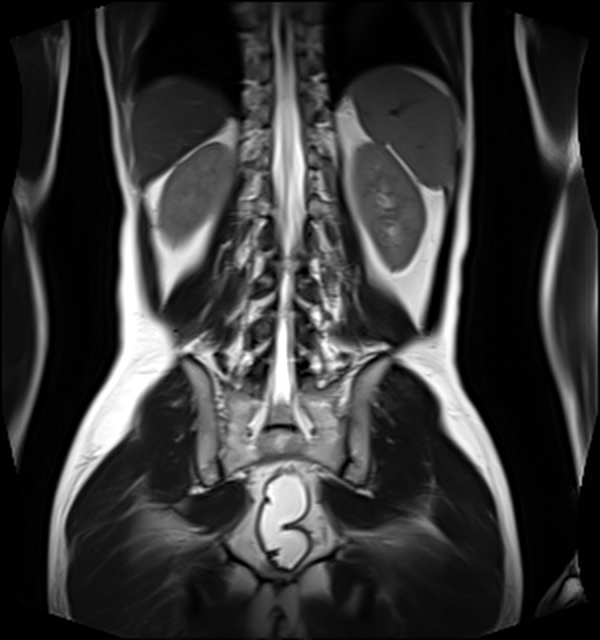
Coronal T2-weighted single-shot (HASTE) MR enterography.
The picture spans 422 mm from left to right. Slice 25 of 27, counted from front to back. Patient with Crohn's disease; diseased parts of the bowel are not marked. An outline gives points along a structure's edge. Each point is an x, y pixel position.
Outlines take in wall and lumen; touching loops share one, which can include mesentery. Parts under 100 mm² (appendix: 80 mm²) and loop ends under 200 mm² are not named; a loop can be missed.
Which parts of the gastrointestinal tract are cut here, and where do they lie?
Seen on this image: the rectum.
The rectum lies at outline 280,468 297,470 311,496 309,513 301,525 309,530 313,549 289,573 278,573 268,567 266,556 254,535 262,486.